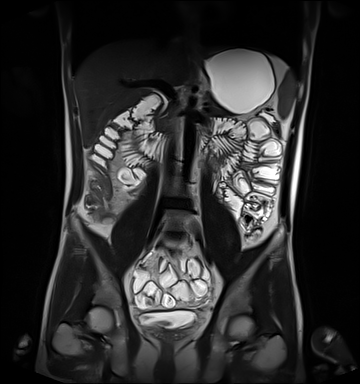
Bowel MRI (enterography), T2-weighted, coronal plane.
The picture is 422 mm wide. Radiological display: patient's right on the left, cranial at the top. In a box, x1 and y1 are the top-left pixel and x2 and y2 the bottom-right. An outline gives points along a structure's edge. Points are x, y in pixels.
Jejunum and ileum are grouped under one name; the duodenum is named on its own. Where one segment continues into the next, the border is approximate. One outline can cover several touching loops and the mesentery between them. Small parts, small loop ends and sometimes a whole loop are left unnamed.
This slice shows the stomach on the patient's left, the duodenum on both sides of the midline, the small intestine on both sides of the midline, the cecum on the patient's right, the ascending colon on the patient's right, the transverse colon on the patient's left, the descending colon on the patient's left and the sigmoid colon.
{"stomach": "box x1=202 y1=47 x2=276 y2=115", "duodenum": "box x1=129 y1=92 x2=167 y2=162; outline 211,116 226,118 222,125 223,131 219,134 212,135 208,142 203,147 201,147 199,144 199,128 208,127 211,124", "small intestine": "outline 123,131 131,131 134,149 151,162 151,165 146,169 144,179 130,192 123,187 117,178 118,170 125,164 119,151 120,133; box x1=131 y1=252 x2=211 y2=310; box x1=202 y1=116 x2=282 y2=233", "cecum": "outline 90,189 106,202 103,204 103,206 109,215 100,222 93,221 84,208 84,197 89,192", "ascending colon": "outline 126,110 129,112 131,130 123,130 119,133 120,138 117,142 114,157 109,162 109,177 113,190 111,200 107,202 89,187 89,182 97,173 89,167 86,154 107,123", "transverse colon": "outline 262,110 272,114 278,123 272,127 265,118 257,116 257,114", "descending colon": "outline 259,226 262,228 261,234 257,238 253,240 251,240 250,241 245,240 244,237 252,236 252,230; box x1=273 y1=124 x2=280 y2=137", "sigmoid colon": "outline 161,239 164,240 168,246 176,250 177,252 176,256 174,257 169,256 168,250 163,247 161,247 157,250 155,250 154,248 155,244 156,244 158,241"}